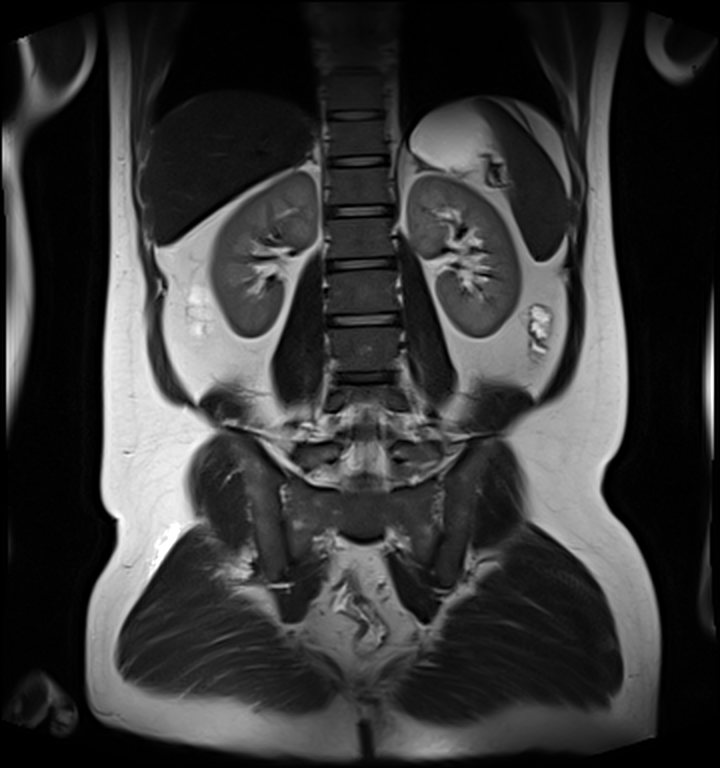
Bowel MRI (enterography), T2-weighted, coronal plane.
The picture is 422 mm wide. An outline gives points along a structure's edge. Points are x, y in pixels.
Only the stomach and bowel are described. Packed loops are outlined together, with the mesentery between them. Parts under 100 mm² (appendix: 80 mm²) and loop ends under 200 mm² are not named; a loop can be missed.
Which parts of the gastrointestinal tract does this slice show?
This slice shows the stomach on the patient's left, the ascending colon on the patient's right, the descending colon on the patient's left, the sigmoid colon and the rectum.
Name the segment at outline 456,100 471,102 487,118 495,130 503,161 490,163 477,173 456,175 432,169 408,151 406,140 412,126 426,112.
Stomach.
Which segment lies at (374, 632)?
Rectum.
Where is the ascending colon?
Outline 194,288 201,292 205,312 205,335 201,339 192,335 186,315 186,296.
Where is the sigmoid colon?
Outline 342,570 353,572 357,593 349,599 332,601 330,588 338,581.
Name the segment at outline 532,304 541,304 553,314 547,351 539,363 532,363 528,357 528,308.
Descending colon.